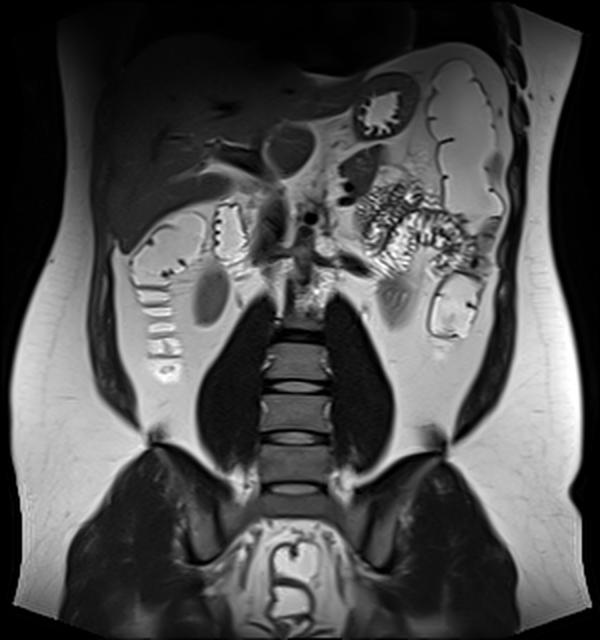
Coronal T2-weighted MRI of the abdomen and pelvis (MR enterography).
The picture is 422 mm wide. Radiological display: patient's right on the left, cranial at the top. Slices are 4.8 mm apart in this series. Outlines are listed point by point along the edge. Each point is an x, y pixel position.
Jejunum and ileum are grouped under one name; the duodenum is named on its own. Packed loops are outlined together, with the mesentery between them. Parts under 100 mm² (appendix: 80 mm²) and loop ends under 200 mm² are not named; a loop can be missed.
Gastrointestinal tract on this slice:
- Stomach: outline (384, 72) (405, 72) (417, 82) (421, 95) (415, 113) (409, 123) (391, 137) (369, 141) (358, 139) (352, 125) (358, 92) (370, 78)
- Duodenum: outline (226, 200) (235, 200) (241, 206) (247, 224) (253, 271) (243, 281) (234, 281) (212, 253) (212, 214) (216, 206)
- Small intestine: outline (398, 180) (419, 180) (424, 188) (433, 190) (441, 198) (443, 211) (457, 222) (461, 233) (470, 240) (481, 242) (481, 253) (474, 255) (467, 265) (452, 269) (434, 281) (424, 273) (424, 268) (436, 255) (436, 250) (420, 247) (413, 254) (407, 271) (378, 275) (364, 251) (352, 216) (360, 198) (374, 184)
- Ascending colon: outline (184, 210) (195, 210) (205, 216) (207, 239) (201, 255) (174, 275) (169, 284) (173, 319) (183, 346) (183, 371) (175, 383) (162, 385) (152, 377) (146, 365) (148, 318) (142, 313) (128, 279) (128, 260) (158, 224)
- Transverse colon: outline (448, 58) (465, 58) (473, 66) (489, 96) (491, 113) (486, 113) (475, 101) (462, 97) (457, 91) (443, 95) (430, 93) (430, 78) (434, 70)
- Descending colon: outline (450, 92) (457, 92) (462, 98) (475, 102) (486, 114) (493, 112) (497, 143) (487, 171) (495, 191) (505, 202) (505, 211) (487, 247) (483, 241) (466, 237) (456, 218) (442, 205) (436, 142) (426, 129) (426, 100) (428, 94) (443, 96); outline (478, 256) (487, 260) (487, 267) (481, 272) (485, 287) (477, 317) (469, 335) (456, 341) (440, 359) (434, 353) (434, 338) (426, 329) (430, 300) (438, 282) (446, 274) (469, 268)
- Sigmoid colon: outline (298, 538) (313, 540) (321, 550) (319, 573) (309, 583) (302, 583) (294, 577) (296, 566) (289, 555) (272, 553) (268, 559) (274, 546) (282, 542) (295, 542)
- Rectum: outline (272, 554) (289, 556) (295, 566) (293, 577) (315, 596) (313, 627) (303, 639) (284, 639) (266, 619) (264, 612) (270, 599) (268, 560)